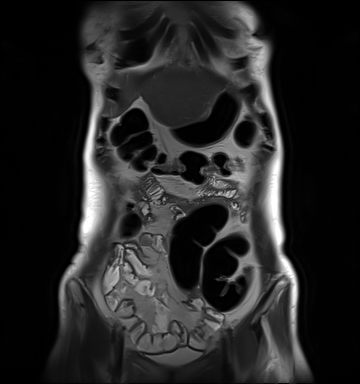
Magnetic resonance enterography at 3 T, coronal T2 HASTE.
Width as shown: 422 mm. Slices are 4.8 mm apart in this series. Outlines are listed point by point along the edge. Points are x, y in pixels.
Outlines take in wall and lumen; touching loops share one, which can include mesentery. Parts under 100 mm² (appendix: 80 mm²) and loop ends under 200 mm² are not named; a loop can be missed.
Gastrointestinal tract on this slice:
- Stomach: outline 224,91 232,93 238,99 240,110 236,120 223,139 204,147 193,147 181,143 174,137 171,131 173,128 205,119 218,95
- Small intestine (jejunum and ileum): outline 145,232 161,234 165,239 167,249 165,252 158,252 150,246 142,245 142,253 139,257 151,268 150,280 160,290 168,293 170,297 169,317 177,320 189,330 194,326 198,315 191,311 184,302 188,298 191,290 198,288 202,291 202,299 205,305 224,315 221,328 211,337 205,348 195,349 184,345 159,353 140,351 131,341 128,331 123,326 117,315 111,311 105,303 101,292 101,279 112,256 113,244 127,240 137,242 139,236, not counting the area inside outline 130,290 132,290 140,296 152,299 154,313 150,325 148,325 144,320 137,315 137,309 133,299 127,296 127,293; outline 150,171 167,193 185,198 189,201 196,198 196,191 206,184 208,175 215,175 220,179 236,182 238,189 243,194 246,206 245,219 242,221 237,215 234,215 226,201 220,197 209,197 202,203 194,205 185,216 177,221 174,219 168,204 151,204 150,211 154,220 143,223 133,236 128,238 121,237 120,223 126,214 126,204 129,201 129,187 132,184 136,185 140,178
- Transverse colon: outline 134,107 140,108 145,113 149,123 148,130 152,135 152,143 157,150 156,155 164,153 167,156 165,164 170,164 177,160 179,155 186,150 193,150 204,154 210,161 212,160 212,155 217,152 224,153 228,160 234,160 239,156 244,165 243,168 231,171 231,175 228,178 223,176 220,172 206,174 206,178 201,184 187,181 179,174 152,174 151,170 155,157 145,162 145,170 136,170 130,161 120,158 117,148 110,140 112,127 128,110; outline 246,116 255,123 257,127 257,134 250,146 243,148 234,142 233,131 235,126
- Sigmoid colon: outline 215,203 222,204 227,209 227,221 221,229 216,232 209,244 201,247 202,252 199,262 197,285 190,291 183,291 175,283 169,264 168,258 172,229 179,220 187,216 193,210 206,204; outline 233,233 242,235 247,240 249,248 244,255 235,256 238,261 237,268 226,278 226,280 234,281 243,273 245,267 250,266 252,268 251,281 243,300 236,307 228,311 219,311 206,301 200,287 203,275 203,259 206,251 214,243